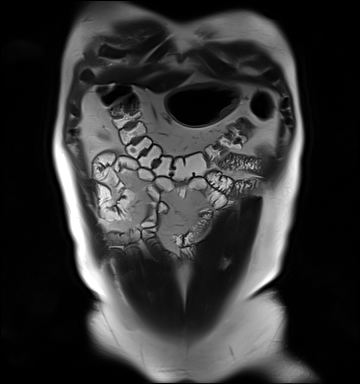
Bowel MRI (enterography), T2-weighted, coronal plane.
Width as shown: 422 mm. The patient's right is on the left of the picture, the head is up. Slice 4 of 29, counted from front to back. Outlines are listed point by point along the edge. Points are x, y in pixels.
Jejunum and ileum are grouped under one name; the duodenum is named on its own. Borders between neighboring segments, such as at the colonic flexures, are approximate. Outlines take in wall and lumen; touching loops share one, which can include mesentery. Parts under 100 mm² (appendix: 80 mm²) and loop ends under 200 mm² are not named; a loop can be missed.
Seen on this image: the stomach, the small intestine (jejunum and ileum) on both sides of the midline and the transverse colon on both sides of the midline.
{"stomach": "outline 209,82 238,88 240,99 237,106 222,119 206,126 189,127 174,120 164,106 165,97 184,86", "small intestine (jejunum and ileum)": "outline 261,143 271,143 273,145 273,152 268,158 268,174 260,193 261,202 258,209 250,209 241,199 239,199 231,210 216,217 200,236 200,239 206,237 207,238 194,257 189,259 154,254 141,240 137,244 138,251 126,253 121,256 116,256 109,248 106,238 107,233 112,230 127,232 131,228 138,227 146,215 147,206 152,201 146,192 149,183 140,179 134,170 128,170 119,175 120,180 135,196 127,209 127,217 123,220 110,222 101,218 98,214 97,198 93,192 91,173 91,162 98,152 110,149 118,155 127,153 137,163 148,169 155,176 166,176 171,180 189,181 198,176 205,175 209,168 213,168 215,164 222,160 229,151 252,156 251,150, minus the area inside outline 222,170 240,170 256,175 256,176 247,179 234,179 229,175 224,174, outline 111,188 113,188 114,190 118,193 118,197 116,199 113,198 and outline 188,189 200,192 209,206 198,210 195,223 186,232 174,233 171,236 173,243 179,250 177,255 165,248 157,235 161,219 170,209 169,205 162,199 162,194 175,191 180,198 184,198", "transverse colon": "outline 114,84 129,85 137,95 139,110 141,112 140,119 145,124 147,130 145,135 148,136 155,144 159,144 164,155 188,155 193,154 197,150 204,151 206,144 214,143 217,138 226,130 227,125 234,122 239,117 247,118 255,128 252,135 240,147 233,146 229,148 228,146 224,156 214,164 209,165 205,174 197,175 189,180 171,179 164,173 152,173 148,168 137,162 126,151 125,144 121,142 117,129 111,121 108,108 101,102 96,92 96,89 100,86 111,86; outline 258,89 269,92 273,98 275,109 272,117 268,120 259,120 250,110 249,103 251,97"}